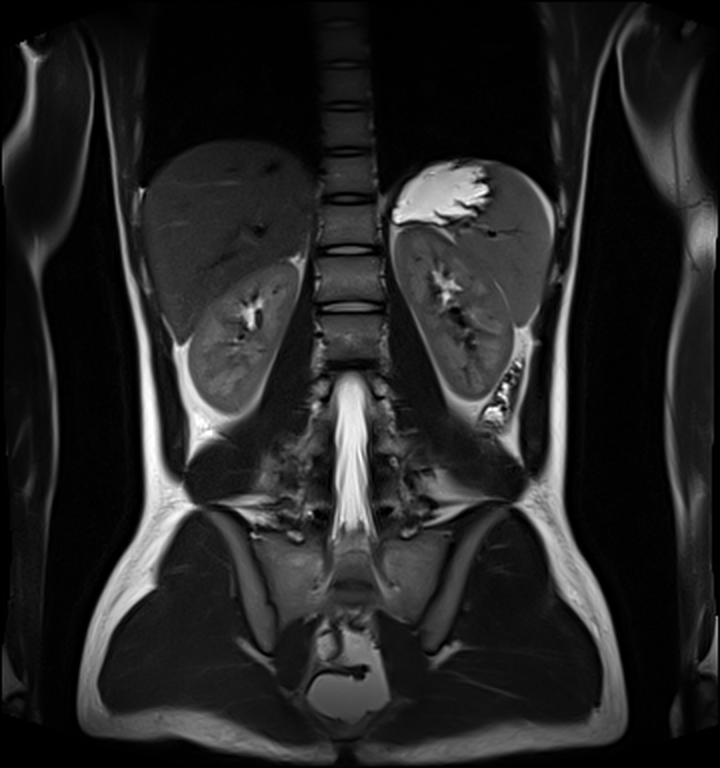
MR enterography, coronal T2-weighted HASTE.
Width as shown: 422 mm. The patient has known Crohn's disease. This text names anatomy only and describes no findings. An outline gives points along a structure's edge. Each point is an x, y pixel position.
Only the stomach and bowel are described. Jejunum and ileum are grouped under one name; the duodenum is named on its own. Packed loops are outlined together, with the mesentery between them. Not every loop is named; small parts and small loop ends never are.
Seen on this image: the stomach on the patient's left, the jejunum/ileum, the descending colon on the patient's left, the sigmoid colon and the rectum.
{"stomach": "outline 448,158 487,166 493,186 493,201 487,211 477,221 449,227 425,223 394,225 388,214 402,182 422,166", "jejunum/ileum": "outline 324,626 331,626 341,636 341,653 331,661 320,661 316,655 316,636", "descending colon": "outline 514,360 523,362 515,409 507,429 503,433 494,433 478,423 478,414", "sigmoid colon": "outline 338,606 343,606 356,624 371,630 381,654 381,667 370,667 365,663 342,667 330,663 342,653 342,636 332,629 336,623 332,612", "rectum": "outline 360,664 381,668 387,674 393,697 385,709 359,723 342,723 326,719 306,705 304,688 316,672"}